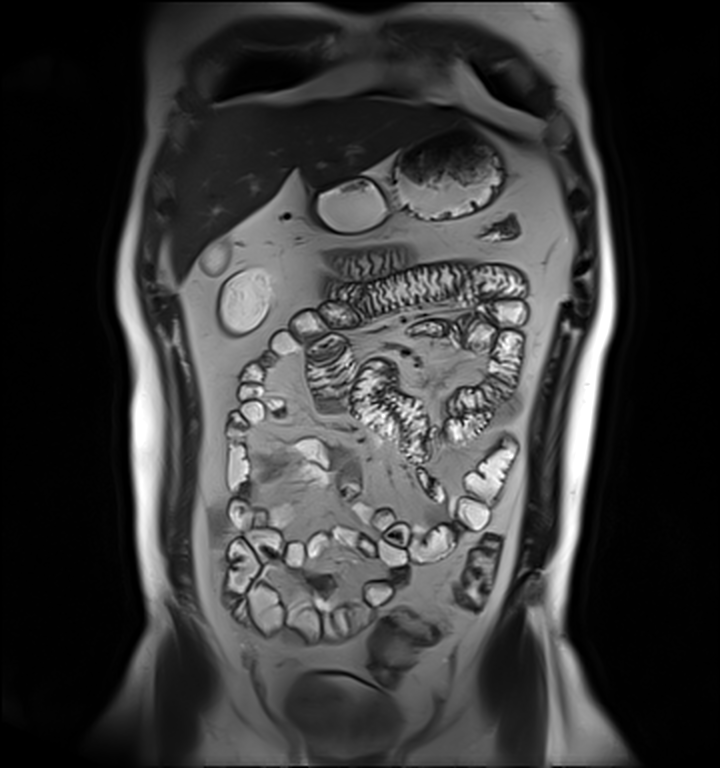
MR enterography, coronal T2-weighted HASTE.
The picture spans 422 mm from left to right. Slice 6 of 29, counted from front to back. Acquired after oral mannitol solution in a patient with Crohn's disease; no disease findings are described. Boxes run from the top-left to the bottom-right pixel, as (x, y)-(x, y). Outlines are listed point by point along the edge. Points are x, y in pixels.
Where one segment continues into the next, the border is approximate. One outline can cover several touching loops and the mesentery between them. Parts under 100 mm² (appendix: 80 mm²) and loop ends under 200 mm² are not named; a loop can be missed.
Seen on this image: the stomach, the small intestine on both sides, the transverse colon on both sides, the descending colon on the left side and the sigmoid colon.
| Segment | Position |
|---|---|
| stomach | box (308, 176)-(393, 235); box (390, 120)-(507, 221) |
| small intestine | outline (386, 244) (407, 244) (415, 252) (414, 264) (457, 260) (465, 264) (469, 274) (474, 266) (484, 262) (509, 262) (529, 276) (529, 291) (523, 299) (531, 308) (531, 317) (527, 325) (519, 328) (527, 339) (513, 391) (491, 410) (489, 423) (477, 437) (454, 443) (442, 435) (431, 461) (412, 463) (396, 451) (399, 423) (391, 447) (380, 449) (366, 426) (350, 415) (347, 407) (341, 413) (318, 411) (304, 379) (302, 345) (299, 353) (280, 357) (277, 365) (265, 372) (267, 391) (259, 399) (265, 404) (275, 396) (285, 404) (287, 413) (276, 419) (268, 411) (263, 421) (249, 426) (243, 443) (250, 458) (256, 454) (279, 458) (281, 471) (275, 479) (262, 481) (258, 472) (266, 468) (251, 468) (247, 476) (251, 484) (249, 507) (261, 506) (269, 514) (278, 504) (289, 504) (293, 521) (281, 530) (286, 542) (303, 544) (308, 534) (331, 532) (334, 526) (343, 524) (367, 534) (377, 544) (384, 532) (360, 521) (350, 509) (352, 502) (361, 500) (374, 508) (389, 506) (395, 519) (410, 528) (423, 526) (431, 530) (440, 524) (451, 524) (454, 520) (448, 515) (450, 496) (472, 497) (460, 481) (462, 476) (475, 470) (504, 434) (517, 440) (519, 451) (505, 474) (499, 503) (489, 508) (489, 523) (481, 531) (468, 529) (455, 544) (453, 553) (443, 559) (431, 563) (408, 559) (409, 585) (394, 591) (385, 605) (372, 607) (371, 621) (351, 639) (330, 643) (322, 635) (319, 641) (310, 643) (287, 623) (273, 633) (264, 633) (253, 623) (244, 627) (222, 603) (222, 582) (232, 569) (226, 546) (244, 533) (232, 525) (226, 513) (226, 504) (234, 494) (226, 487) (226, 450) (230, 442) (224, 437) (228, 414) (238, 403) (240, 366) (269, 350) (270, 334) (285, 328) (294, 312) (317, 308) (326, 301) (320, 291) (326, 278) (337, 278) (342, 284) (356, 281) (340, 277) (328, 265) (328, 250) (361, 250), not counting the area inside outline (448, 294) (462, 306) (473, 306) (473, 313) (466, 311) (453, 321) (445, 317) (420, 319) (408, 325) (405, 333) (447, 336) (458, 350) (489, 346) (489, 357) (487, 373) (479, 378) (479, 383) (456, 385) (445, 396) (443, 407) (447, 415) (441, 420) (440, 429) (426, 417) (421, 395) (394, 387) (400, 379) (400, 368) (393, 357) (378, 355) (360, 363) (348, 338) (334, 330) (355, 328) (362, 318) (431, 302) and outline (334, 540) (342, 548) (357, 548) (360, 554) (372, 560) (381, 558) (384, 564) (391, 566) (389, 577) (365, 582) (361, 592) (363, 599) (351, 607) (343, 603) (333, 609) (328, 607) (326, 602) (336, 591) (336, 580) (331, 573) (304, 577) (298, 569) (306, 558) (317, 558); outline (302, 438) (317, 438) (326, 448) (351, 450) (355, 465) (361, 472) (359, 495) (346, 497) (340, 493) (338, 478) (341, 469) (325, 468) (329, 480) (327, 487) (308, 479) (304, 475) (304, 464) (310, 460) (290, 449) (292, 442); outline (420, 466) (429, 468) (431, 479) (443, 484) (447, 494) (445, 501) (436, 503) (428, 499) (428, 490) (414, 475) (416, 468) |
| transverse colon | box (216, 268)-(273, 339); box (474, 212)-(521, 241) |
| descending colon | box (464, 530)-(505, 573) |
| sigmoid colon | outline (394, 606) (407, 606) (430, 624) (445, 622) (449, 626) (449, 635) (431, 647) (420, 649) (413, 669) (403, 676) (399, 685) (395, 689) (384, 689) (376, 685) (370, 670) (366, 669) (366, 642) (380, 618); box (450, 566)-(497, 615) |